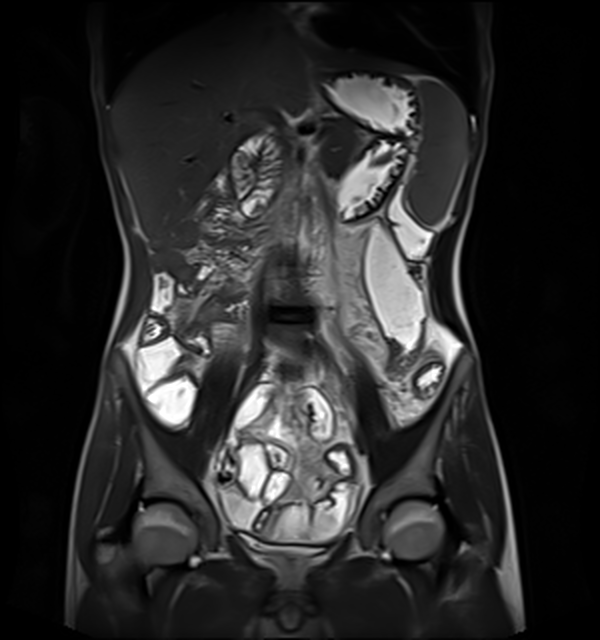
MR enterography, coronal T2-weighted HASTE.
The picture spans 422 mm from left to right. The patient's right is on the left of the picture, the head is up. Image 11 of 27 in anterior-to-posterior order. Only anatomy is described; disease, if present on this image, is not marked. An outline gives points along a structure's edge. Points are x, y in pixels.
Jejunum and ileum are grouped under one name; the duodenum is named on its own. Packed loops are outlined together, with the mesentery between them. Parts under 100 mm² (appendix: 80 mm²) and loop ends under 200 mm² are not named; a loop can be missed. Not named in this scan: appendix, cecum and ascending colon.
{"stomach": "outline 344,70 371,70 409,80 417,94 421,126 419,133 407,142 409,155 405,171 393,191 373,213 353,223 344,223 336,215 332,188 344,168 374,139 374,134 338,113 318,91 318,82 322,78", "small intestine (jejunum and ileum)": "outline 256,130 271,130 281,138 283,167 281,185 273,203 263,215 248,219 245,224 243,235 255,246 255,261 249,269 231,274 237,289 245,292 249,305 239,321 220,321 211,326 213,351 209,357 194,357 189,361 184,357 177,364 178,370 187,370 195,376 199,393 189,419 183,425 168,425 152,411 134,379 136,336 146,313 148,278 154,273 154,244 186,194 190,190 199,190 220,168 227,166 240,138, excluding the area inside outline 190,250 197,250 199,252 199,257 192,261 182,253 182,252 189,252, outline 206,284 213,284 215,287 211,291 206,291, outline 198,296 203,296 203,299 197,306 197,309 193,312 193,315 190,315 192,313 192,308 194,307 194,300 and outline 178,298 181,298 181,299 177,302 177,307 173,310 173,319 172,319 172,318 170,317 170,310 172,309 172,306 176,303 176,300 177,300; outline 264,372 277,384 277,391 267,409 243,430 244,436 267,442 270,438 266,430 272,418 290,407 294,392 302,386 319,388 333,406 335,433 329,441 314,441 306,431 306,420 302,419 301,425 293,428 293,441 283,444 291,456 293,483 281,498 282,502 302,499 302,482 308,474 317,474 328,482 355,482 361,488 355,511 341,531 325,541 270,541 253,531 238,529 222,511 214,483 216,452 232,427 238,404", "transverse colon": "outline 378,218 391,224 405,263 415,281 425,290 425,333 419,361 415,371 401,381 388,379 382,373 384,342 362,277 366,244 374,220", "descending colon": "outline 396,190 401,190 403,209 416,222 435,232 427,260 427,275 423,282 425,289 416,281 406,263 398,247 396,232 388,219 388,202; outline 432,350 443,358 445,369 435,391 422,399 416,395 414,378 416,370 422,367", "sigmoid colon": "outline 336,444 349,446 357,458 353,479 328,469 326,465 326,452"}